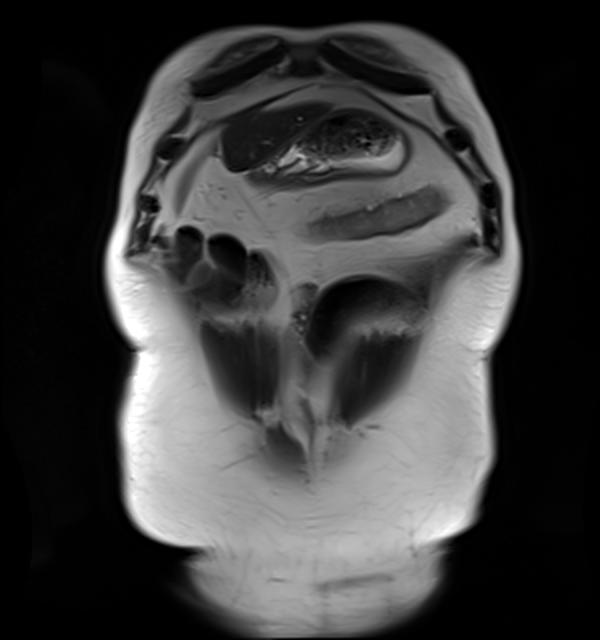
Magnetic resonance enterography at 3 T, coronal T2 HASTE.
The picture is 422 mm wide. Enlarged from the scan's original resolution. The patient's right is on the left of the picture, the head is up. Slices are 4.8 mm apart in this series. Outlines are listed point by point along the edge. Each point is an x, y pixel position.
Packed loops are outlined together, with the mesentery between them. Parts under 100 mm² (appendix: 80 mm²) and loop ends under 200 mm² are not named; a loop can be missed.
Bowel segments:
- Stomach: outline 344,108 369,110 405,132 411,155 399,173 389,177 338,179 323,185 298,187 293,191 274,191 267,185 254,185 248,179 248,172 254,166 273,160 292,142 309,136 320,122
- Small intestine: outline 178,226 197,226 201,230 201,253 185,274 183,283 170,271 170,266 180,261 176,239; outline 214,232 231,234 234,240 243,244 248,254 254,250 261,252 275,288 269,303 248,303 244,297 239,307 226,307 211,297 190,295 186,291 188,284 196,283 196,272 204,264 212,263 208,238; outline 304,282 315,284 315,297 305,318 303,333 296,333 292,329 292,314 298,305 298,286
- Transverse colon: outline 424,186 445,190 451,198 451,205 419,229 406,231 397,237 378,235 369,239 336,239 325,243 312,243 304,235 306,224 312,220 371,208 398,196 417,194
- Sigmoid colon: outline 350,272 393,278 409,290 411,301 405,309 388,307 381,313 350,315 337,326 333,347 323,355 316,355 304,343 306,318 320,294 340,276